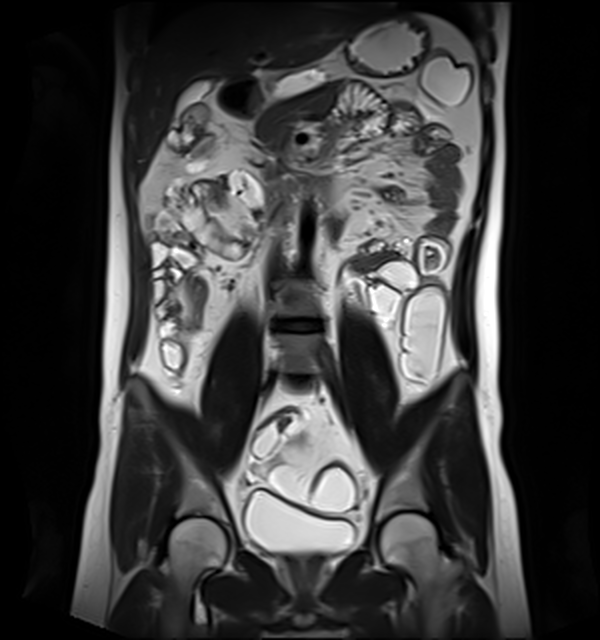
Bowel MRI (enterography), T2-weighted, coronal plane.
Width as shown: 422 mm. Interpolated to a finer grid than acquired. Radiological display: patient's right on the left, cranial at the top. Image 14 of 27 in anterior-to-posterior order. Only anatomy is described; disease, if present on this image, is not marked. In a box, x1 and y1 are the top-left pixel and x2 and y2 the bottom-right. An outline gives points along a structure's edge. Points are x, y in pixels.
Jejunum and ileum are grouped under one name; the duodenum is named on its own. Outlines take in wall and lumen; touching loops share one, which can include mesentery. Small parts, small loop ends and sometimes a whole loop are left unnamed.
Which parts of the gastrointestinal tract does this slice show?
Seen on this image: the stomach, the duodenum, the small bowel on both sides of the midline, the cecum on the patient's right, the ascending colon on the patient's right, the transverse colon on both sides of the midline, the descending colon on the patient's left and the sigmoid colon.
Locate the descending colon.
Box x1=400 y1=280 x2=447 y2=351.
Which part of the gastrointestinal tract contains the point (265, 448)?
Small bowel.
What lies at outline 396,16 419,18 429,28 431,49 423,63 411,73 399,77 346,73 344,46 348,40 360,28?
Stomach.